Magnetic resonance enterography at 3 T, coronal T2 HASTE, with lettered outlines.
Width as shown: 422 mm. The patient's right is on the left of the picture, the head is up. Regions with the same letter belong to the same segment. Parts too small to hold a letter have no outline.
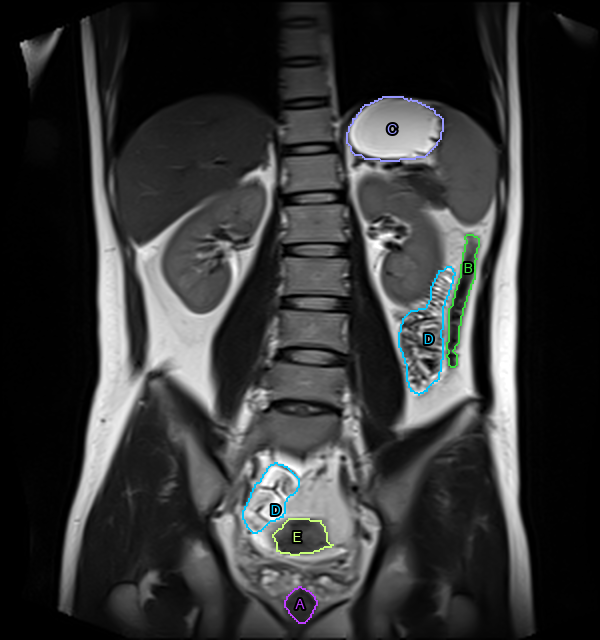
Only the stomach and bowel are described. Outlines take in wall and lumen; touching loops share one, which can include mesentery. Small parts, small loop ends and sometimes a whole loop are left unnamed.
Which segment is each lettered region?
A: rectum
B: descending colon
C: stomach
D: small intestine
E: sigmoid colon